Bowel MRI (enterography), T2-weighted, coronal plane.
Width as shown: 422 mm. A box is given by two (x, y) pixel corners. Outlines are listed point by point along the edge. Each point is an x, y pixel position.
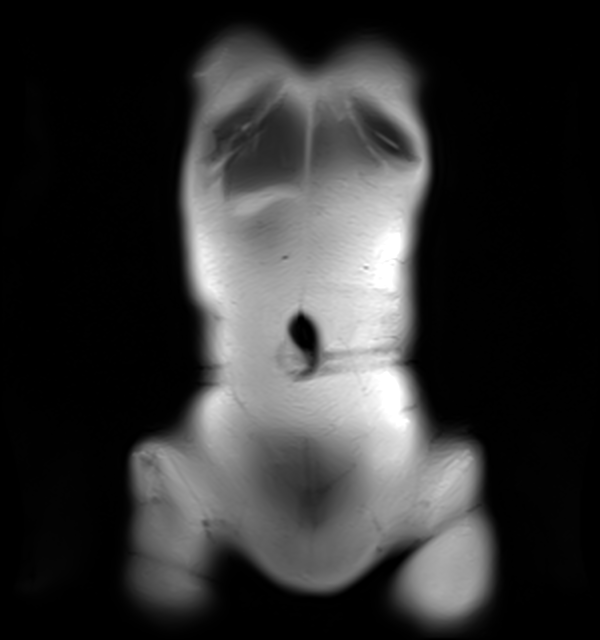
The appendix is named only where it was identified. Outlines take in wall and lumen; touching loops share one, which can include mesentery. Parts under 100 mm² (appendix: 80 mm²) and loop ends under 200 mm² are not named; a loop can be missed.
No stomach, small bowel, colon or rectum is identified on this slice.